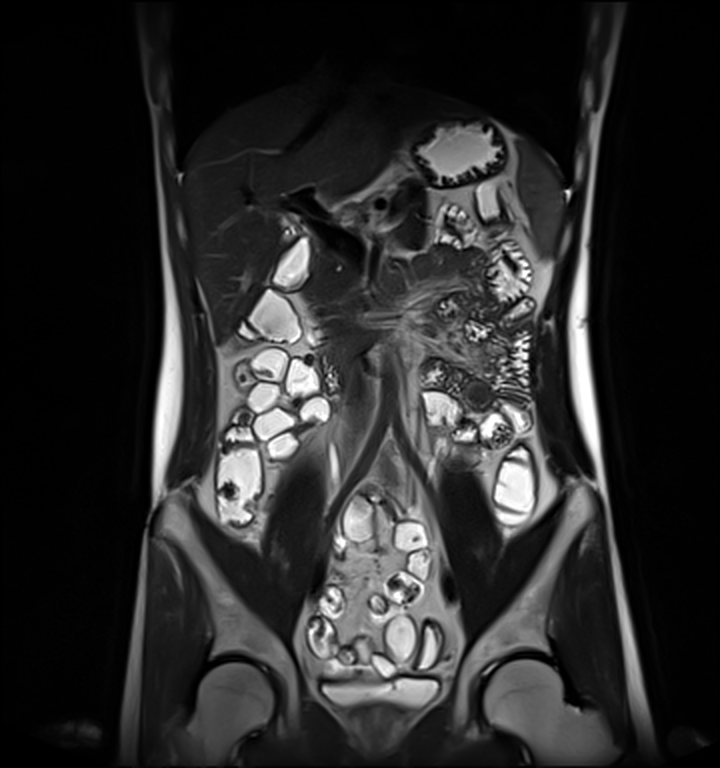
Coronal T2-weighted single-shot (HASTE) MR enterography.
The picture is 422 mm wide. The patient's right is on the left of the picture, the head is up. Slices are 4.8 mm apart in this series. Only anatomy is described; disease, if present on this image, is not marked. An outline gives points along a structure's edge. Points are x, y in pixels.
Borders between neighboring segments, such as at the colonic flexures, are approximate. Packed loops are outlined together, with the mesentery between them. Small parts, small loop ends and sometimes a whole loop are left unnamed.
{"stomach": "outline 450,118 481,118 497,126 507,144 507,163 497,175 451,189 438,189 426,181 410,148 426,128", "duodenum": "outline 300,234 307,234 313,242 311,275 301,289 284,293 270,285 270,272 282,248; outline 326,356 337,368 337,375 343,386 339,393 332,393 326,387 326,376 322,369 322,360; outline 394,256 405,258 414,270 419,270 423,281 399,305 384,309 376,303 376,298 384,264", "small bowel": "outline 312,330 321,332 321,343 315,351 325,387 335,394 331,398 333,411 325,423 303,432 299,449 289,459 272,461 254,433 254,416 244,403 246,392 256,383 248,360 268,346 283,348 290,354 301,352; outline 394,514 417,518 429,534 431,571 425,593 405,608 417,626 417,647 391,679 378,679 371,673 356,673 343,679 330,677 326,664 314,657 306,645 306,622 316,611 316,600 332,570 337,570 345,594 345,611 333,622 337,639 347,644 365,634 378,652 384,651 382,626 368,617 368,598 406,565 406,554 392,543; outline 364,486 375,486 383,500 375,514 377,549 372,551 367,545 348,543 345,557 334,561 332,540 342,510 350,496; outline 446,202 461,206 480,228 507,228 533,272 529,288 529,295 535,300 531,316 533,423 507,449 496,451 479,463 448,449 444,432 426,423 420,405 420,366 428,356 443,358 470,372 481,372 486,363 482,348 470,345 457,329 438,329 433,335 424,329 428,310 448,291 448,284 424,277 416,258 430,249 434,216 440,204", "cecum": "outline 234,494 255,506 255,521 249,527 234,529 222,525 216,517 214,496", "ascending colon": "outline 240,404 253,416 251,427 265,470 265,487 255,505 244,501 239,493 214,495 218,436 232,410; outline 240,360 247,362 255,376 255,383 247,391 238,391 232,379 232,368; outline 270,288 291,300 301,320 301,339 295,343 258,341 238,345 236,328 240,320 246,319 258,298", "transverse colon": "outline 482,180 487,180 489,187 485,192 485,199 479,205 474,205 472,192 476,184", "descending colon": "outline 488,180 497,180 501,186 501,199 511,218 509,227 484,225 476,215 474,206 486,199 490,187; outline 518,442 529,446 537,466 539,489 535,493 512,493 494,483 500,460", "sigmoid colon": "outline 424,618 433,618 443,626 445,651 433,669 414,671 410,667 410,658 418,647 418,632; outline 494,484 512,494 537,492 535,511 525,523 504,527 496,519 492,501"}